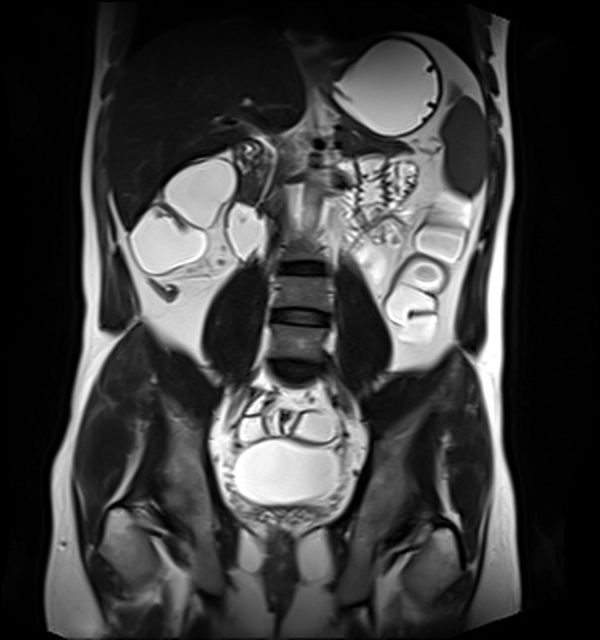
Coronal T2-weighted MRI of the abdomen and pelvis (MR enterography).
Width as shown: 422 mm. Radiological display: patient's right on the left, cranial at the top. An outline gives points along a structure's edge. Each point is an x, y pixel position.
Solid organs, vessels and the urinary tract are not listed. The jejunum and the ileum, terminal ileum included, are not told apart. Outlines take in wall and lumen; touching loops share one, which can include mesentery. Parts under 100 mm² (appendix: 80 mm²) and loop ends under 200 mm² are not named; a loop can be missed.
This slice shows the stomach on the patient's left, the duodenum on both sides of the midline, the small intestine on both sides of the midline, the appendix on the patient's right, the ascending colon on the patient's right, the descending colon on the patient's left, the sigmoid colon and the rectum.
The stomach lies at outline 382,36 407,36 427,46 441,68 441,105 437,113 409,137 384,139 372,135 324,99 332,76 360,50.
Duodenum, 3 separate parts: outline 230,200 257,204 273,224 273,235 267,240 265,255 259,261 242,263 228,247 224,214; outline 242,138 257,138 267,146 271,161 269,171 263,179 255,171 249,175 240,175 230,163 234,144; outline 350,156 359,180 357,209 351,215 344,215 340,190 344,187 346,178 339,169 332,167 332,162.
The small intestine lies in 3 separate regions: outline 258,368 267,374 275,394 267,404 265,415 269,418 274,410 283,410 286,406 290,410 299,410 299,413 285,435 272,439 266,433 242,445 236,432 242,414 250,405 250,378; outline 332,150 342,156 347,156 331,162 331,167 339,170 345,179 343,185 332,185 326,189 326,182 322,175 322,164; outline 360,154 385,154 390,158 393,156 394,160 407,160 419,166 413,187 389,212 409,230 403,247 395,251 384,249 371,231 360,231 343,247 340,245 342,224 358,209 360,180 354,169 354,160.
The appendix lies at outline 144,274 157,278 162,286 168,284 179,286 177,299 171,303 166,303 148,285.
The ascending colon lies at outline 204,158 229,160 239,176 237,185 207,234 209,247 205,257 197,265 174,269 163,279 152,277 138,269 126,241 126,230 158,193 170,172.
The descending colon lies at outline 448,192 465,196 473,204 473,225 465,253 451,268 451,279 441,290 439,313 398,313 393,316 393,321 388,321 384,317 382,302 398,266 412,251 412,234 428,206 440,194.
The sigmoid colon lies in 3 separate regions: outline 300,408 333,410 339,418 337,437 327,445 294,441 288,432 296,423; outline 364,232 371,232 387,254 389,273 383,287 370,281 348,251 348,244; outline 414,312 431,312 434,316 439,314 439,325 431,343 412,345 392,335 390,328 394,316.
The rectum lies at outline 276,526 281,526 295,538 295,549 287,555 274,553 268,545 268,536.